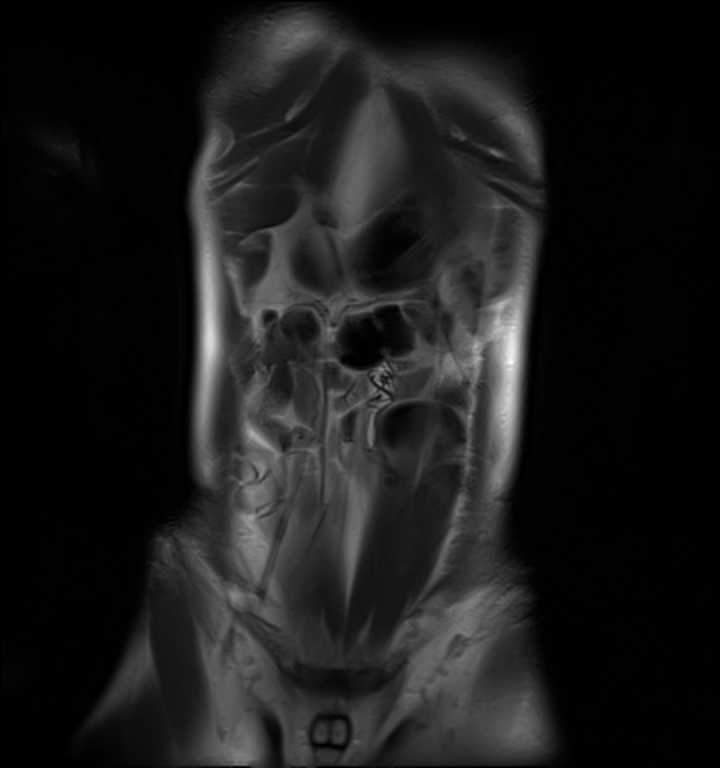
Bowel MRI (enterography), T2-weighted, coronal plane.
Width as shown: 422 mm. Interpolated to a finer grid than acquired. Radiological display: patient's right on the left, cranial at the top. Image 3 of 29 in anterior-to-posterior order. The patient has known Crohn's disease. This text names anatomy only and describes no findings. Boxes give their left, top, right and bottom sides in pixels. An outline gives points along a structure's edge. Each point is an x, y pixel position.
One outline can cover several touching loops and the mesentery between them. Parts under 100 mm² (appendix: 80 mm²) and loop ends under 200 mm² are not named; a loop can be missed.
This slice shows the stomach on both sides, the jejunum/ileum, the transverse colon on both sides and the sigmoid colon.
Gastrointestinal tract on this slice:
- Stomach: box left=290, top=240, right=331, bottom=291; box left=350, top=204, right=461, bottom=291
- Jejunum/ileum: outline (384, 362) (391, 362) (404, 378) (419, 376) (419, 389) (396, 397) (385, 407) (370, 407) (363, 397) (343, 407) (336, 405) (338, 392) (326, 385) (328, 370) (361, 386) (366, 376)
- Transverse colon: box left=280, top=308, right=321, bottom=345; box left=330, top=302, right=451, bottom=369
- Sigmoid colon: box left=374, top=402, right=425, bottom=447